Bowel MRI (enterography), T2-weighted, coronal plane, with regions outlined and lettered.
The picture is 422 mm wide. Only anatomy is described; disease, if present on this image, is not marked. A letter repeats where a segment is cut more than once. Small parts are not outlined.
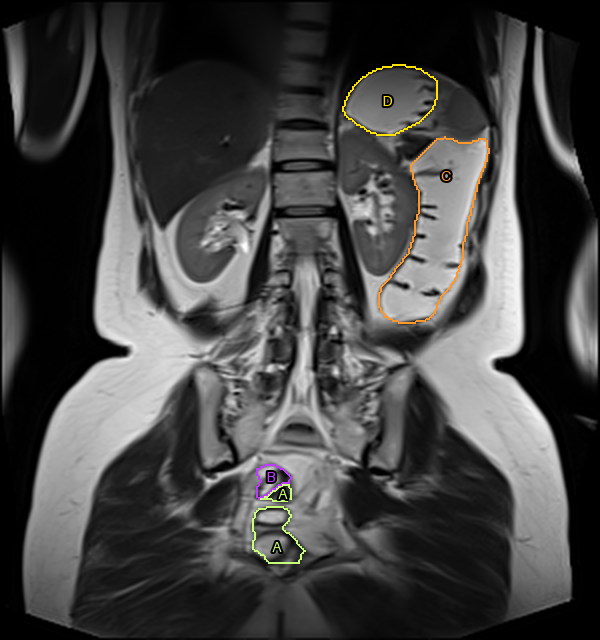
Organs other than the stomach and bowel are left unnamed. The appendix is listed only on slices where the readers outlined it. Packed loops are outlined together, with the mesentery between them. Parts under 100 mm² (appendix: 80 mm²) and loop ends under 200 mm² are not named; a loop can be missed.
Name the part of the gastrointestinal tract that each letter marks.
A: rectum
B: sigmoid colon
C: descending colon
D: stomach